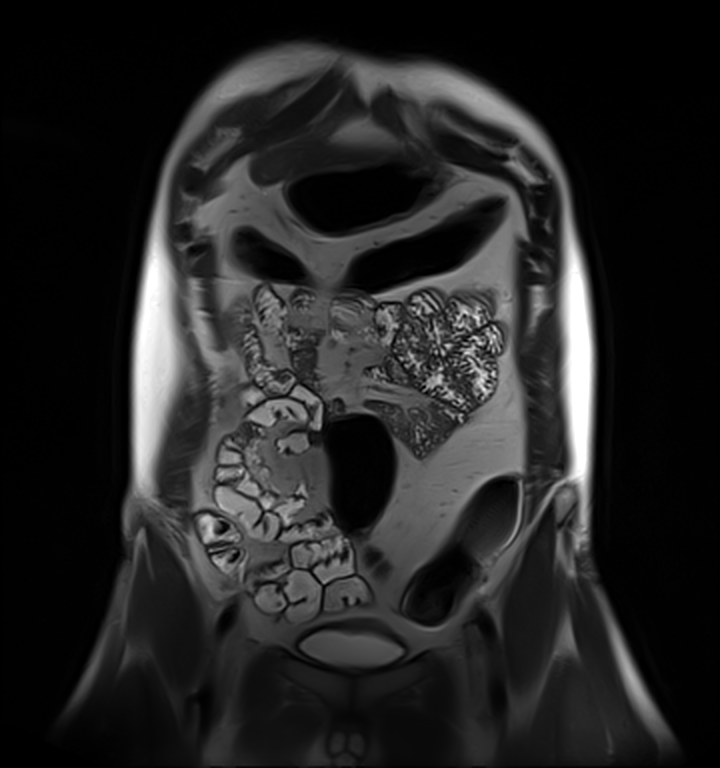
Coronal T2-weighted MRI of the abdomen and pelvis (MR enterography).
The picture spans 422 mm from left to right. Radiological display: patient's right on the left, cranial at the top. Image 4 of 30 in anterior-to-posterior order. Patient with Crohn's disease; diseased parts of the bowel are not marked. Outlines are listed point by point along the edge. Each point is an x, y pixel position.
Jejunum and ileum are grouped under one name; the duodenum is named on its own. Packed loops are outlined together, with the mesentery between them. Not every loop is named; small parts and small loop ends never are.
This slice shows the stomach on both sides of the midline, the small bowel on both sides of the midline, the transverse colon on both sides of the midline, the descending colon on the patient's left and the sigmoid colon.
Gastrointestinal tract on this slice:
- Stomach: outline 402,148 411,148 435,160 451,175 437,199 401,221 355,235 326,237 300,223 284,201 284,186 300,174
- Small bowel: outline 258,284 269,284 286,302 292,290 313,286 315,301 309,309 289,308 289,323 302,328 325,330 328,306 338,294 401,302 420,288 437,288 446,294 456,290 493,290 495,317 505,326 505,349 497,360 499,385 495,393 427,459 416,459 390,433 383,419 362,407 368,398 393,402 402,408 423,406 428,401 413,387 370,387 372,382 364,375 364,368 381,362 386,348 368,343 359,335 332,337 326,333 321,338 315,360 319,393 324,398 341,398 347,408 345,413 326,421 319,445 301,455 276,453 274,442 286,429 281,423 261,440 259,453 271,472 271,485 280,494 289,494 298,482 307,484 309,499 298,520 331,510 339,529 355,546 357,571 371,586 375,599 369,607 354,607 333,615 324,613 307,623 290,623 285,617 258,611 242,586 208,561 192,527 194,512 216,507 212,501 216,446 224,434 242,423 244,413 234,390 246,381 246,372 236,346 228,339 228,314 232,304 238,298 249,298, excluding the area inside outline 260,326 275,334 287,350 289,367 278,367 268,361 and outline 244,538 262,544 279,544 283,553 275,559 254,563 242,547
- Transverse colon: outline 242,224 257,228 293,252 313,274 313,283 272,283 244,273 230,253 230,234; outline 488,194 503,194 507,198 507,215 481,251 459,269 377,295 360,295 340,287 348,262 362,250 421,232
- Descending colon: outline 510,472 523,478 523,519 517,535 483,564 477,583 445,623 424,627 400,615 398,600 406,582 446,543 474,492 482,482
- Sigmoid colon: outline 354,412 377,416 385,424 397,456 391,499 365,539 344,533 334,517 330,505 330,464 324,449 324,428 328,422; outline 368,546 381,550 389,562 391,573 387,579 376,579 364,563 364,550